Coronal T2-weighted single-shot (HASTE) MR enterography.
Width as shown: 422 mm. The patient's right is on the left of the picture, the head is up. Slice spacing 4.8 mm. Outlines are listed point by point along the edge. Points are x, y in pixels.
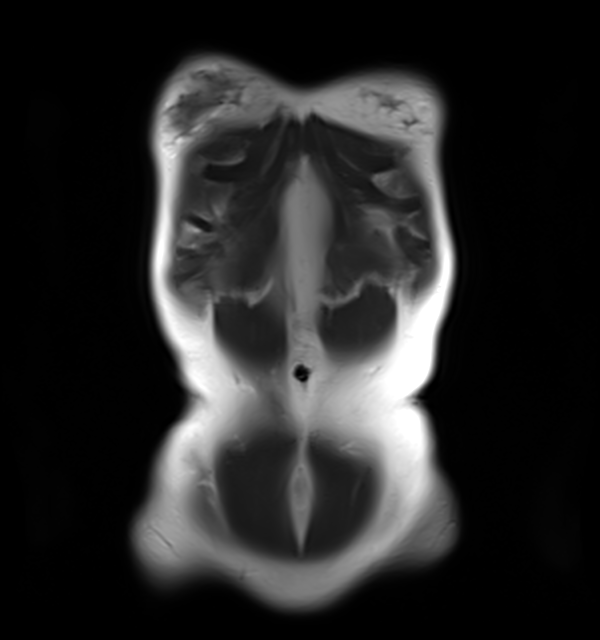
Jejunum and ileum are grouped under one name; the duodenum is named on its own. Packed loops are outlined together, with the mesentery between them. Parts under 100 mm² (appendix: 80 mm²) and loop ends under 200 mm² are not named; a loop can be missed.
No stomach, small bowel, colon or rectum is identified on this slice.